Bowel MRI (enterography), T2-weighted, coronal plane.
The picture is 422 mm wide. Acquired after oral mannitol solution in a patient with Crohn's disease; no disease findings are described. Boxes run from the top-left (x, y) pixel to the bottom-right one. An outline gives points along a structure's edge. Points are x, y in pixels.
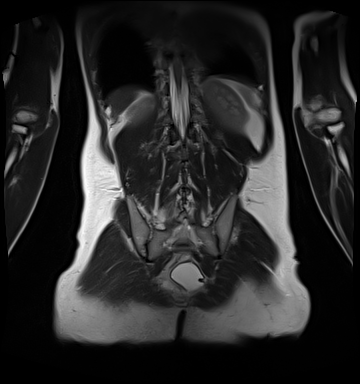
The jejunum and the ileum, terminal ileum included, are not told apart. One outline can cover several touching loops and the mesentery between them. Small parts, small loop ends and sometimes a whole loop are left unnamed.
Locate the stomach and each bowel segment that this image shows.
The rectum occupies box (169, 255) to (204, 290).